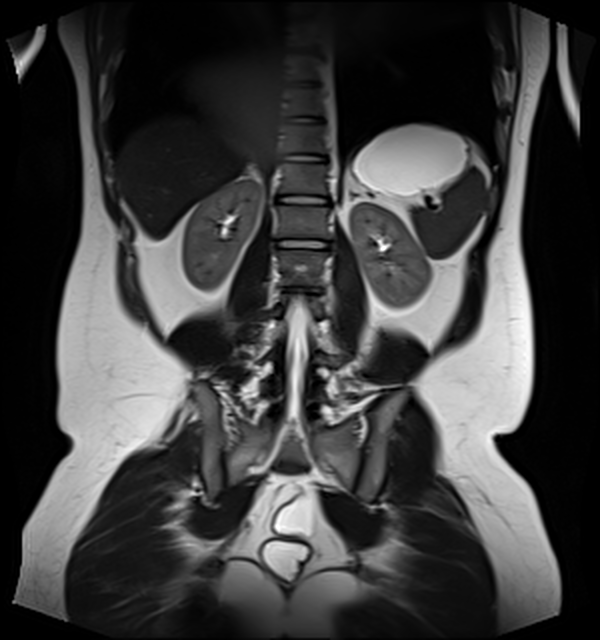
MR enterography, coronal T2-weighted HASTE.
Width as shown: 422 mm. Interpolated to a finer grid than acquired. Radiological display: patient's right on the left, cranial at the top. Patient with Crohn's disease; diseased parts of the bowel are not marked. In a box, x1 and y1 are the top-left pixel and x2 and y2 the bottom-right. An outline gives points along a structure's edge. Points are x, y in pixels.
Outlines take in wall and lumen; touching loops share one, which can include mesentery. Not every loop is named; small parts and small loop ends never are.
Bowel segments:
- Stomach: box x1=350 y1=122 x2=469 y2=197
- Rectum: box x1=256 y1=488 x2=319 y2=585